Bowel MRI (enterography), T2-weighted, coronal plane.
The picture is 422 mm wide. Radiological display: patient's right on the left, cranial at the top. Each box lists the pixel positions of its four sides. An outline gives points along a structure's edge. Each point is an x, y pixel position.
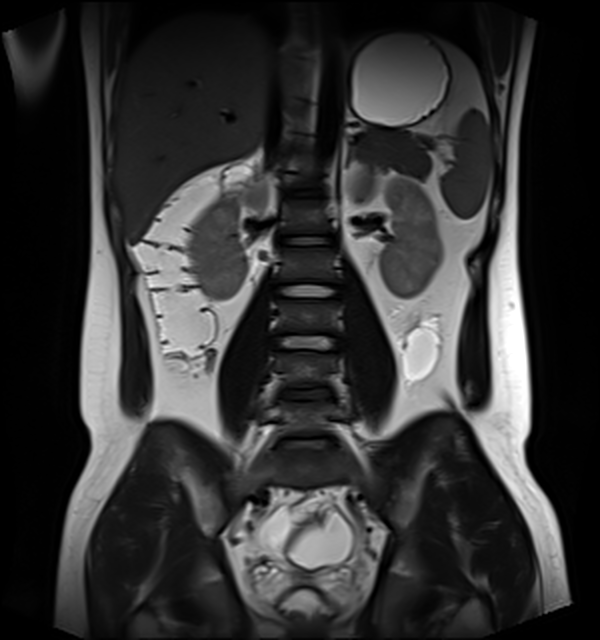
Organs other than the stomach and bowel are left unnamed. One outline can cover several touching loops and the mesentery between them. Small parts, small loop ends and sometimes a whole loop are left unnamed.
The stomach is seen at box left=350, top=30, right=451, bottom=131.
The duodenum lies at box left=220, top=162, right=255, bottom=201.
Small bowel: box left=400, top=316, right=441, bottom=383.
The appendix is seen at outline (210, 348) (215, 350) (215, 365) (209, 373) (206, 373) (204, 371) (204, 368) (208, 363) (206, 350) (209, 350).
The cecum occupies box left=162, top=356, right=207, bottom=375.
Ascending colon: outline (188, 174) (197, 174) (205, 184) (213, 198) (213, 207) (185, 232) (183, 245) (195, 279) (209, 296) (211, 307) (221, 323) (217, 339) (203, 344) (205, 355) (190, 357) (176, 353) (171, 357) (158, 357) (158, 330) (148, 305) (142, 270) (130, 246) (148, 229) (162, 202).
The transverse colon lies at outline (222, 162) (229, 162) (229, 165) (219, 176) (221, 197) (216, 201) (196, 172).
The sigmoid colon lies in 2 separate regions: box left=256, top=502, right=295, bottom=565; outline (328, 506) (337, 506) (337, 509) (353, 524) (353, 533) (344, 529) (339, 523) (330, 523) (322, 517).
Rectum, 2 separate parts: box left=274, top=584, right=345, bottom=625; box left=290, top=516, right=353, bottom=571.